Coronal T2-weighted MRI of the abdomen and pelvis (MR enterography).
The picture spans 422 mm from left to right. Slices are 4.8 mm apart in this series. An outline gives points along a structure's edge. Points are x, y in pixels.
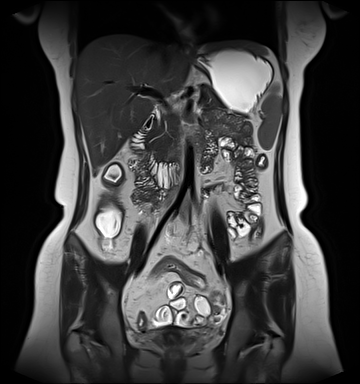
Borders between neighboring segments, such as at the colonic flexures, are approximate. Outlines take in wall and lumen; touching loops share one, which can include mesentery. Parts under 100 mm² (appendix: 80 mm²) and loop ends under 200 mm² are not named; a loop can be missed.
Seen on this image: the stomach to the left of the midline, the duodenum, the small intestine (jejunum and ileum) on both sides of the midline, the ascending colon to the right of the midline, the transverse colon to the right of the midline, the descending colon to the left of the midline, the sigmoid colon on both sides of the midline and the rectum.
The stomach is seen at outline 230,46 245,47 253,53 267,59 273,67 271,83 261,102 250,112 228,111 213,91 210,80 195,64 198,55.
Duodenum, 2 separate parts: outline 151,113 155,114 155,122 149,130 146,139 149,150 154,152 158,161 177,160 180,163 180,183 171,190 160,188 149,174 143,157 134,155 129,150 129,141 132,134; outline 195,123 201,129 203,142 202,157 199,165 195,163 195,149 192,142 193,126.
Small intestine (jejunum and ileum), 3 separate parts: outline 141,157 153,182 166,192 166,197 156,210 156,214 152,213 151,208 134,206 129,196 135,186 133,181 136,175 128,168 126,163 130,158 137,160; outline 171,281 180,281 185,286 181,295 186,299 187,304 185,307 190,315 190,321 198,313 192,302 195,296 200,294 207,298 213,290 222,293 226,297 226,319 216,329 207,327 185,329 172,324 165,328 153,326 151,324 151,316 154,311 159,306 167,304 170,300 166,296 166,287; outline 206,107 217,107 230,114 236,114 252,125 252,139 256,149 253,158 253,168 257,178 256,191 261,194 262,211 250,225 248,234 232,241 227,232 226,213 232,210 237,215 245,208 244,203 237,200 232,193 228,194 225,191 221,194 213,193 207,198 203,195 203,190 209,184 222,183 224,189 228,185 233,187 235,184 233,180 234,166 223,157 219,147 217,155 212,159 212,169 205,174 200,171 204,149 202,135 203,119 201,114.
The ascending colon occupies outline 116,190 119,191 118,196 121,199 124,209 123,224 119,234 114,238 114,246 108,251 103,251 97,244 99,234 93,224 93,216 97,209 100,195 105,192 113,194.
The transverse colon lies at outline 110,162 118,162 125,172 124,183 114,190 108,189 101,182 101,173.
The descending colon is seen at outline 260,153 263,153 267,156 267,166 264,169 260,169 255,164 255,159.
The sigmoid colon lies in 3 separate regions: outline 140,310 145,312 145,316 147,318 147,324 144,331 140,331 137,327 138,324 136,320; outline 166,255 178,257 191,269 204,275 208,283 208,287 204,291 199,291 195,287 185,284 179,275 173,271 167,271 161,277 157,276 155,278 149,278 148,276 152,268; outline 260,217 264,218 263,235 255,242 248,243 247,239 249,237 249,232.
The rectum is seen at outline 168,349 179,349 182,351 182,355 178,359 171,359 165,355.